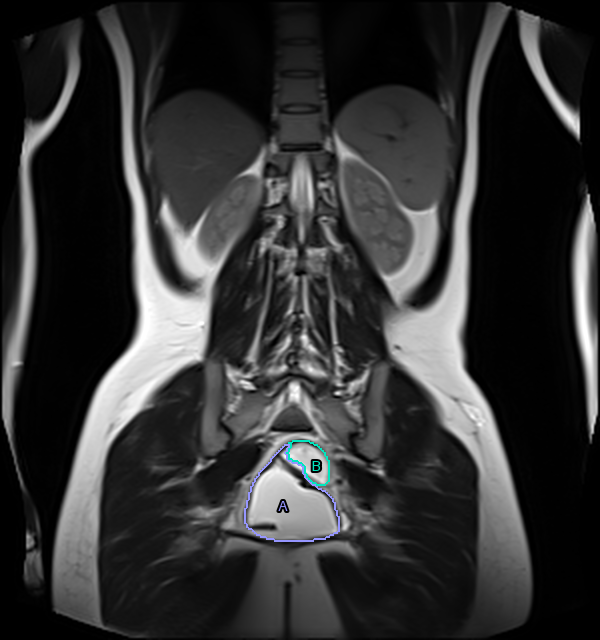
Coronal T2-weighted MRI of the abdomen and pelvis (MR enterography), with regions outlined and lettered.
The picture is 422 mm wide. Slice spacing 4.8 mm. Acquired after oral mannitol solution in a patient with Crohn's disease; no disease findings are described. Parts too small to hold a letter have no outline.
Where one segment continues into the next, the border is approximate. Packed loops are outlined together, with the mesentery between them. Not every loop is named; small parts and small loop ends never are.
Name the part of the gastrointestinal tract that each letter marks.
A: rectum
B: sigmoid colon